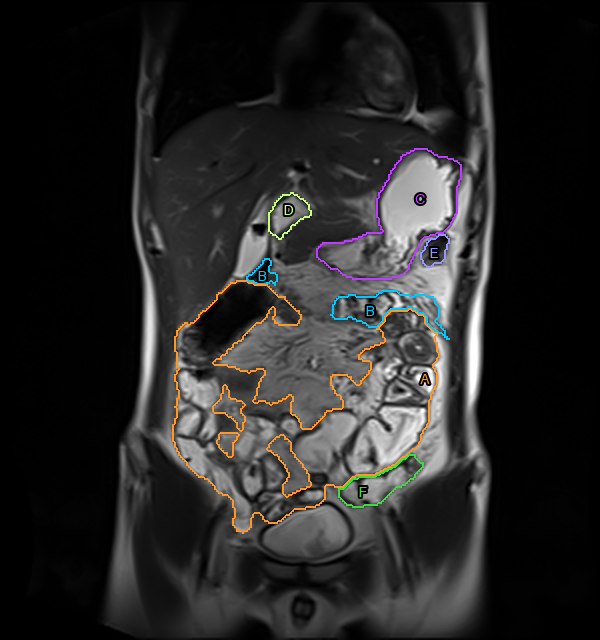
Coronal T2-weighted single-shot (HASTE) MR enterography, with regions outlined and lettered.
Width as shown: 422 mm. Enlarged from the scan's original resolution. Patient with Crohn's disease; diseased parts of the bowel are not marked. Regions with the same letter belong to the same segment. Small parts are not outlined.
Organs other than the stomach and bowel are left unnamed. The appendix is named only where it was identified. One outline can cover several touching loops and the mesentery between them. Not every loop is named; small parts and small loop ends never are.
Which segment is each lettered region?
A: small bowel
B: transverse colon
C: stomach
D: duodenum
E: descending colon
F: sigmoid colon